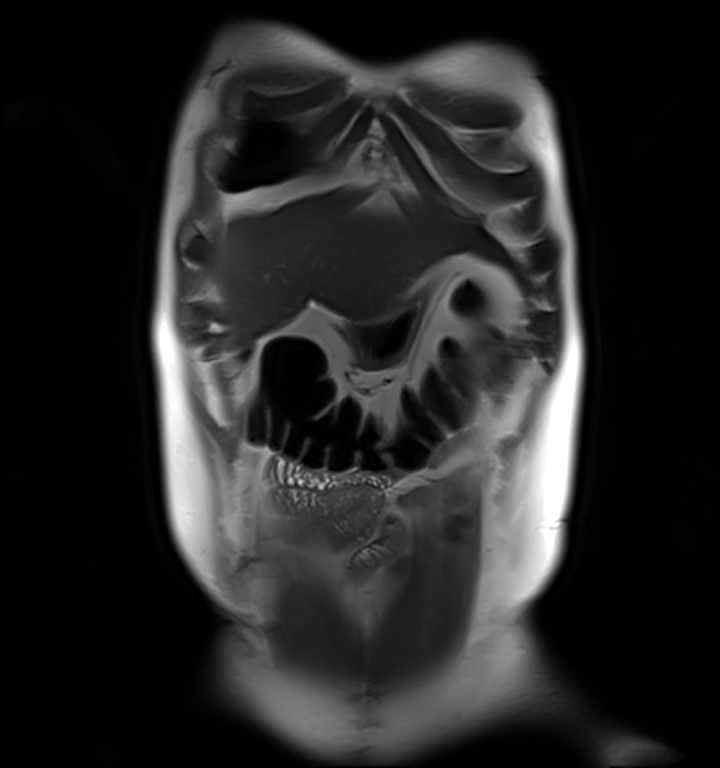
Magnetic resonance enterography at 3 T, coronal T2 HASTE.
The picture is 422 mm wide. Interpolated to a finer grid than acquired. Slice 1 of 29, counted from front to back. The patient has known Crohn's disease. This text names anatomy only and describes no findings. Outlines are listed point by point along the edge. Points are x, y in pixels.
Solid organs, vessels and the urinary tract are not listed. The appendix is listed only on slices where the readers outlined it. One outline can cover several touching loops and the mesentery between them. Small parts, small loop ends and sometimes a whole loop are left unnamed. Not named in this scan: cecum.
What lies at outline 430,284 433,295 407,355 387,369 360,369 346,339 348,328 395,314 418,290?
Stomach.
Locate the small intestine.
Outline 274,454 297,460 306,468 336,474 359,468 401,476 387,490 381,515 395,514 408,526 412,520 398,507 398,496 418,486 445,486 447,505 443,515 451,523 418,535 413,549 397,569 384,565 365,581 356,583 348,577 353,547 332,551 323,545 300,545 286,537 284,518 272,507 272,486 264,471.
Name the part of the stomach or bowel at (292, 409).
Transverse colon.
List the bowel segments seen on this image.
This slice shows the stomach, the small intestine on both sides of the midline and the transverse colon on both sides of the midline.